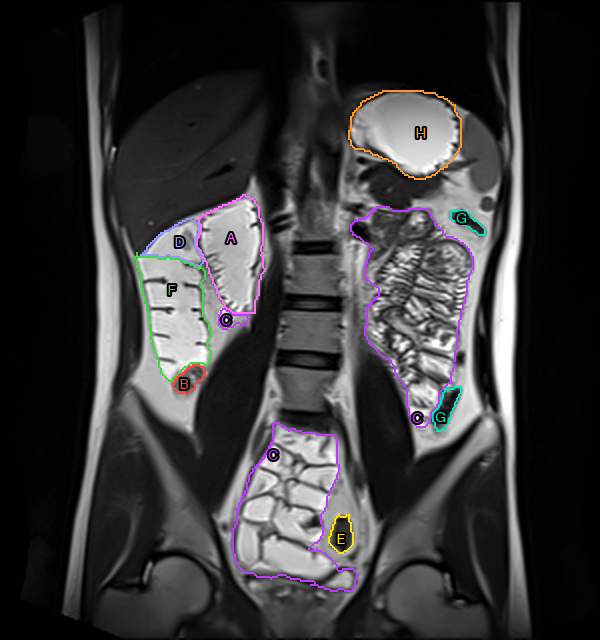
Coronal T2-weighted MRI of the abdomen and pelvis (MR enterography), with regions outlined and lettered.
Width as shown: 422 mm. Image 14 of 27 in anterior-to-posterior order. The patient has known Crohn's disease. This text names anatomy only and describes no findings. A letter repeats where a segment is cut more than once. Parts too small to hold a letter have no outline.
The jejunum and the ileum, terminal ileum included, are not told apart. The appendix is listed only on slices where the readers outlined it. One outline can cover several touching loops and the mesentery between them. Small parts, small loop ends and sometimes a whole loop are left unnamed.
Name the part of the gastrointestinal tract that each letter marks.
A: duodenum
B: appendix
C: small bowel
D: transverse colon
E: sigmoid colon
F: ascending colon
G: descending colon
H: stomach